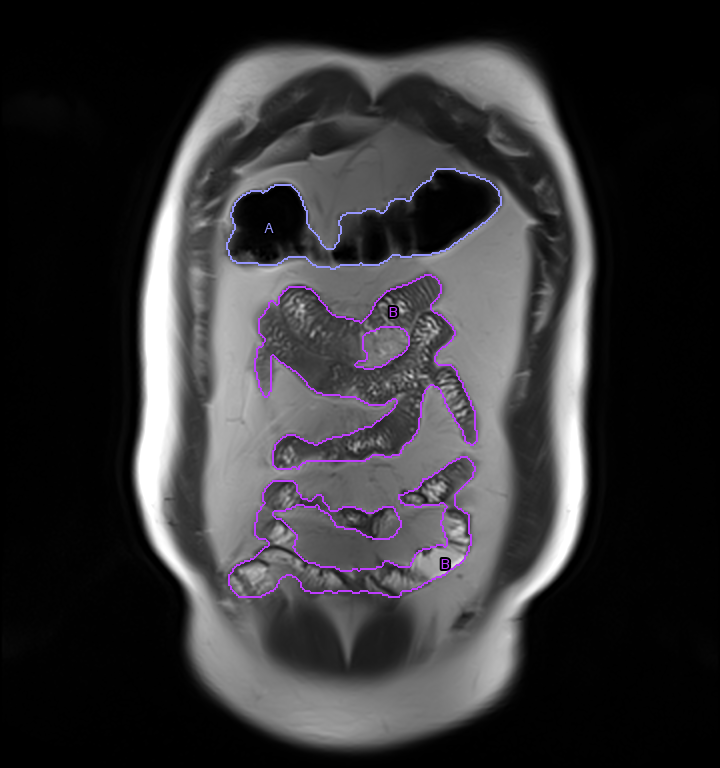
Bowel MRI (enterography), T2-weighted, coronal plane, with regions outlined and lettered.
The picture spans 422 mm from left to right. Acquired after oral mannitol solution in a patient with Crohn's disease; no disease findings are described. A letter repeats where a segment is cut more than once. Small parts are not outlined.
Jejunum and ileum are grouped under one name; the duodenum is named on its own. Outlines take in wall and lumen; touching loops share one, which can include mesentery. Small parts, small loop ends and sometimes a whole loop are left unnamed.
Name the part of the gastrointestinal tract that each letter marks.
A: transverse colon
B: jejunum/ileum